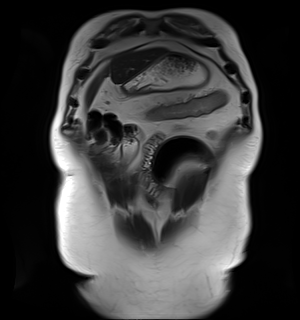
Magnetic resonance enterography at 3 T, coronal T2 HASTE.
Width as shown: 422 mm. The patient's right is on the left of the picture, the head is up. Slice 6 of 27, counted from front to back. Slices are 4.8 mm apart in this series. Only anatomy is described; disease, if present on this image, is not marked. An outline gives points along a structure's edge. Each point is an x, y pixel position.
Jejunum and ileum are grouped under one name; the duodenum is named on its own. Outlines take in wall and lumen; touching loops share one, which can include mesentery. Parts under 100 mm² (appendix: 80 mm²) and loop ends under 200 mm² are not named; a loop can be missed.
Seen on this image: the stomach on both sides of the midline, the small bowel, the transverse colon and the sigmoid colon.
The stomach occupies outline 170,52 184,53 204,63 210,73 208,82 195,89 156,91 133,95 126,94 122,91 121,86 125,82.
The small bowel appears in 2 parts: outline 93,109 99,109 102,114 113,113 118,117 122,124 125,125 127,123 133,123 142,131 143,140 138,143 137,153 125,169 121,169 119,165 120,159 112,159 104,150 95,153 90,149 90,147 97,142 94,137 94,132 88,127 89,112, excluding the area inside outline 107,132 110,135 110,142 108,144 105,143 107,140; outline 157,133 163,134 164,143 159,143 154,149 148,174 156,183 160,184 166,188 174,188 175,193 172,197 169,197 166,194 158,197 155,200 157,203 155,207 154,204 150,202 150,200 146,194 146,189 141,178 140,171 141,162 144,157 142,150 143,145 153,135 155,135.
The transverse colon lies at outline 217,90 226,91 228,94 228,101 223,107 207,114 203,114 198,117 190,116 181,119 157,121 149,120 145,116 147,110 159,105 169,106 177,103 185,103 194,97 203,97.
The sigmoid colon is seen at outline 173,135 187,135 201,139 214,152 215,158 211,163 206,165 200,164 190,157 184,159 174,166 169,178 165,182 158,183 151,176 153,154 157,146 163,145 165,140.